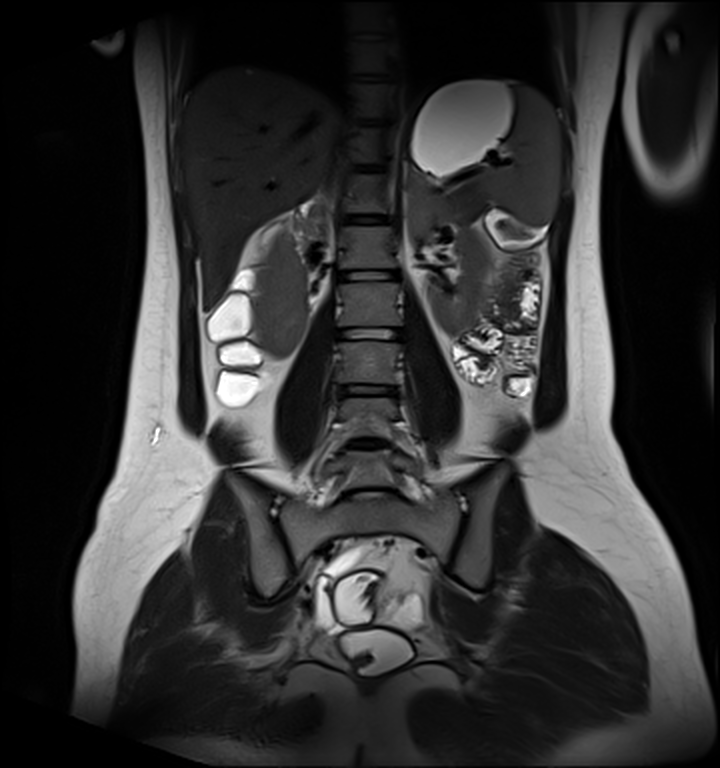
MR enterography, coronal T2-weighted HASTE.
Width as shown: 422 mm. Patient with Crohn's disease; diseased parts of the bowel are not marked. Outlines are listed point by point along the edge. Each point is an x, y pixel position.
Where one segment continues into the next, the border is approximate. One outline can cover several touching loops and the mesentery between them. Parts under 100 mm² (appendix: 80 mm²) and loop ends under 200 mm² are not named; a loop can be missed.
This slice shows the stomach, the duodenum to the right of the midline, the small intestine on both sides of the midline, the ascending colon to the right of the midline, the descending colon to the left of the midline, the sigmoid colon and the rectum.
The stomach is seen at outline 470,76 499,78 513,88 517,100 513,129 485,161 445,179 432,177 420,171 408,157 412,118 434,88.
The duodenum occupies outline 308,198 313,198 315,205 309,217 299,222 305,228 305,235 301,246 301,259 298,259 294,257 290,247 290,228 294,223 290,214 300,202.
Small intestine, 2 separate parts: outline 348,548 357,548 359,557 333,580 329,588 329,607 337,629 328,633 314,623 314,578 328,562; outline 508,256 521,256 523,265 535,268 541,278 533,365 523,371 502,369 493,383 472,385 456,371 450,348 478,321 486,286 496,266.
The ascending colon occupies outline 244,266 251,266 255,274 249,292 253,304 251,339 265,354 261,368 263,387 247,405 230,409 214,395 220,364 214,344 204,333 204,320.
The descending colon appears in 2 parts: outline 492,206 505,210 526,228 547,226 545,239 533,250 539,256 535,267 526,267 519,253 498,249 488,237 482,227 482,216; outline 532,368 535,370 533,391 525,399 508,397 502,391 502,382 508,374 529,374.
The sigmoid colon lies at outline 358,568 375,568 385,574 385,581 375,594 375,603 380,608 388,598 404,592 417,592 423,598 425,608 423,625 404,633 382,625 379,619 365,625 338,623 330,605 332,586 340,576.
Rectum: outline 366,624 407,634 417,650 415,659 379,677 360,677 336,649 336,636 346,626.